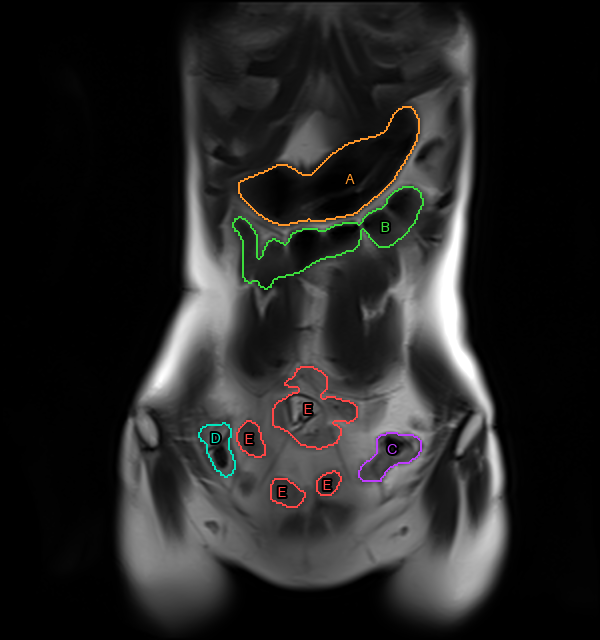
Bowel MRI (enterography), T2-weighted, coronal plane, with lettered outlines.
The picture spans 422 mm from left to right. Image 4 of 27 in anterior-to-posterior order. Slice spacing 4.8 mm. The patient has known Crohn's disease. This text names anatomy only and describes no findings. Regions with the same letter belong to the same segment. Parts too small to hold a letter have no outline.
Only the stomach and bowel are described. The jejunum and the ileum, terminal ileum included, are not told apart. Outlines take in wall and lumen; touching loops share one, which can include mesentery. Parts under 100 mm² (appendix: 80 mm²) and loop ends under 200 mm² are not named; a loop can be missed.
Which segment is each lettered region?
A: stomach
B: transverse colon
C: sigmoid colon
D: cecum
E: small intestine (jejunum and ileum)